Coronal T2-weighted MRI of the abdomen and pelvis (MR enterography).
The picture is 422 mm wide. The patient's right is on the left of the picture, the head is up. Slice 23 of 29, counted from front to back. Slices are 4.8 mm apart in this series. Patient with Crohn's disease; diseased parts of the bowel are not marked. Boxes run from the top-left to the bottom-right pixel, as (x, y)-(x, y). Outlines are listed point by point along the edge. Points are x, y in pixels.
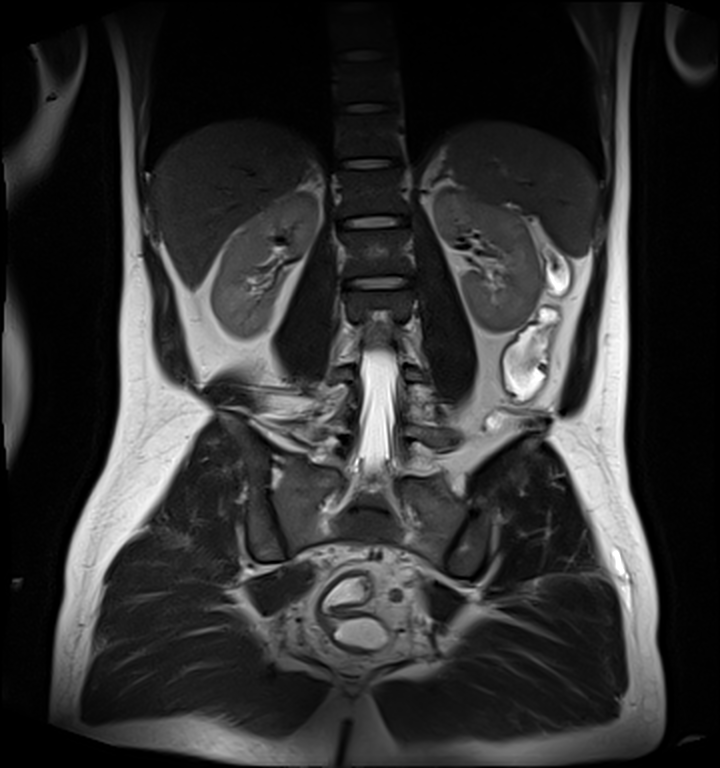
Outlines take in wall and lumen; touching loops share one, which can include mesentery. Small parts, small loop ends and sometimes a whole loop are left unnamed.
Seen on this image: the descending colon on the left side and the rectum.
Bowel segments:
- Descending colon: outline (546, 302) (557, 304) (561, 310) (561, 321) (551, 342) (547, 383) (531, 403) (516, 407) (515, 413) (499, 431) (484, 433) (484, 416) (498, 406) (510, 405) (500, 387) (500, 350) (532, 317) (536, 308); box (540, 246)-(573, 299)
- Rectum: box (316, 570)-(391, 655)